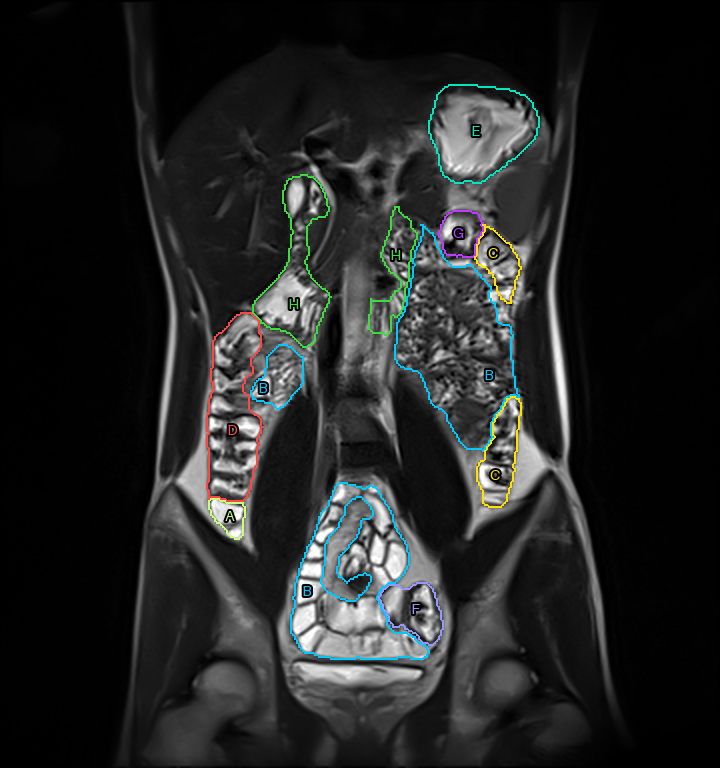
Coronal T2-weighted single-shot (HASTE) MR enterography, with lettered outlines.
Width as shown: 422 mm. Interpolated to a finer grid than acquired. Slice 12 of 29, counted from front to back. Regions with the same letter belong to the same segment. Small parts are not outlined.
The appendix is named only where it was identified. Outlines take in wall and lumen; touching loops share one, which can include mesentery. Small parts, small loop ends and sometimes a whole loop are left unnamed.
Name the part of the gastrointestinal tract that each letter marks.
A: cecum
B: small bowel
C: descending colon
D: ascending colon
E: stomach
F: sigmoid colon
G: transverse colon
H: duodenum